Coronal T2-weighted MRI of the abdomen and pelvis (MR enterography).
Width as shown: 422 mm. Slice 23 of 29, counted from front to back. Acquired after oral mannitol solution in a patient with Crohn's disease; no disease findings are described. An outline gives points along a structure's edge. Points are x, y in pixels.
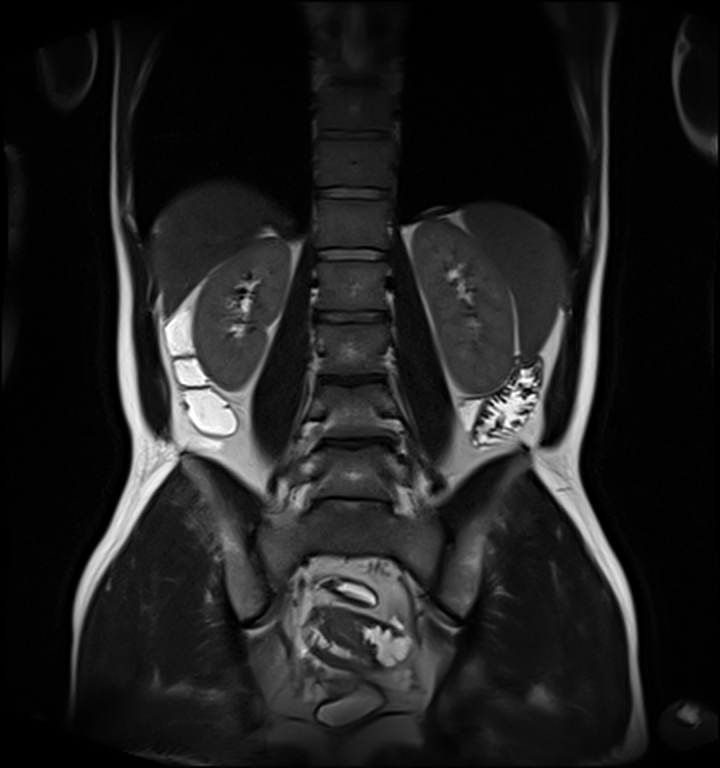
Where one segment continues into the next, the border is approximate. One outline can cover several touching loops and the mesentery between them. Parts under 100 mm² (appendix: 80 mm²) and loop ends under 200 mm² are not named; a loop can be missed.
Seen on this image: the small intestine (jejunum and ileum) on both sides of the midline, the ascending colon to the right of the midline, the descending colon to the left of the midline, the sigmoid colon and the rectum.
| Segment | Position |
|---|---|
| small intestine (jejunum and ileum) | outline 320,604 371,616 359,622 357,635 375,648 375,667 356,665 340,669 302,649 300,630 310,610; outline 330,574 363,580 379,596 377,603 371,607 346,605 329,589 316,587 320,576; outline 522,364 537,364 543,370 531,417 521,429 501,441 489,447 478,445 474,428 486,400 |
| ascending colon | outline 182,304 191,308 193,343 201,367 213,387 229,400 239,420 237,431 219,447 206,447 188,421 164,347 162,326 |
| descending colon | outline 464,396 485,396 473,428 477,445 470,443 456,417 456,404 |
| sigmoid colon | outline 370,624 383,624 398,634 413,636 413,651 393,667 378,667 374,663 376,648 362,637 364,628 |
| rectum | outline 354,678 377,682 387,694 385,707 365,721 345,729 326,729 318,725 312,717 316,704 |